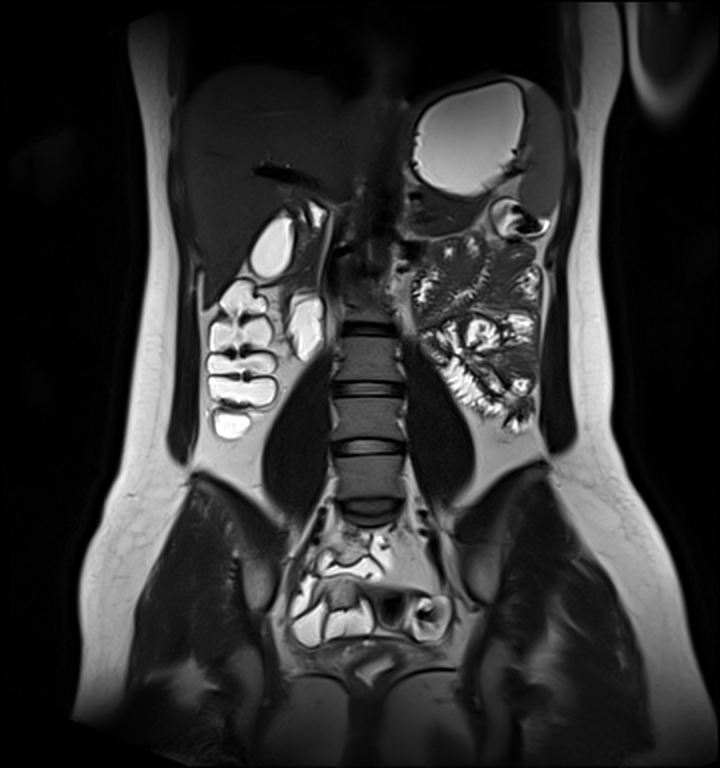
Coronal T2-weighted single-shot (HASTE) MR enterography.
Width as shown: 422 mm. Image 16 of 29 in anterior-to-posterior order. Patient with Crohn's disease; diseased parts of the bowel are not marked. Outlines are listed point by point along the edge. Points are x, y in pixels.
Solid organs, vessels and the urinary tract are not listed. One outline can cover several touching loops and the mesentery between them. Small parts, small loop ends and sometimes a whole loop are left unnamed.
Stomach, 2 separate parts: outline 280,208 293,210 301,230 295,259 291,269 281,277 260,279 250,273 246,254 260,226; outline 500,78 517,82 525,92 527,104 523,147 507,179 487,195 473,199 446,195 418,181 410,169 410,142 420,112 448,92.
The duodenum appears in 2 parts: outline 300,284 315,284 327,306 325,341 307,363 290,353 282,323 284,298 290,288; outline 304,198 313,198 329,210 323,231 313,239 304,239 292,209.
The small intestine (jejunum and ileum) lies in 2 separate regions: outline 360,530 377,530 387,538 393,550 391,569 375,585 368,585 351,575 322,577 315,595 325,592 331,605 339,608 349,606 359,590 371,608 377,627 365,639 334,639 313,649 304,647 290,633 286,613 288,600 306,566 322,550 335,550 346,564 359,558 366,551 358,539; outline 466,230 481,230 494,240 531,240 535,263 541,270 535,381 529,395 522,397 507,415 493,419 484,419 462,405 446,387 420,337 410,301 410,284 422,265 426,248 434,240.
The ascending colon lies at outline 236,278 253,280 259,293 269,300 265,313 273,326 269,349 277,356 275,377 279,391 267,411 258,415 239,439 224,441 214,435 208,419 206,330 218,313 216,304 222,292.
The descending colon appears in 2 parts: outline 502,196 515,198 526,214 549,222 547,231 525,241 500,237 492,229 488,210 490,204; outline 526,396 533,400 533,413 521,433 506,433 502,429 504,420.
The sigmoid colon is seen at outline 356,586 403,586 449,596 455,606 453,627 441,643 418,645 399,633 382,629 364,592.
The rectum occupies outline 382,648 397,652 401,667 375,689 362,689 348,677 348,668 356,660.